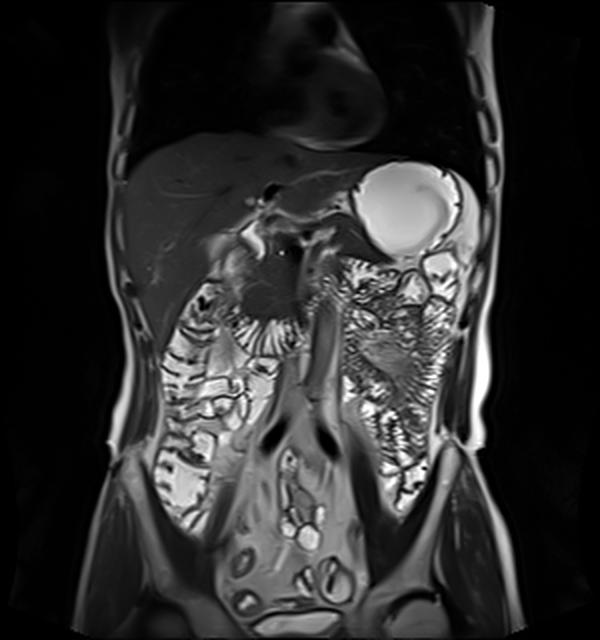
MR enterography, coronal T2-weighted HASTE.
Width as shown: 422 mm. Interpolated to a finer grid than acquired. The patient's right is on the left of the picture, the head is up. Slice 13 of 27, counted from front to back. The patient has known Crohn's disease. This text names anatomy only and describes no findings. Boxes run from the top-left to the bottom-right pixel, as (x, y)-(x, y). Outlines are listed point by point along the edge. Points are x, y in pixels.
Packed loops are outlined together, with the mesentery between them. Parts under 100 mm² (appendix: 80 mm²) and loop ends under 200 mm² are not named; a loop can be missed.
This slice shows the stomach on both sides, the duodenum on both sides, the small intestine on both sides, the cecum on the right side, the ascending colon on the right side, the transverse colon on both sides, the descending colon on the left side and the sigmoid colon.
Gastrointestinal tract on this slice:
- Stomach: box (220, 238)-(257, 279); box (348, 158)-(463, 261)
- Duodenum: outline (338, 254) (357, 256) (365, 260) (365, 265) (357, 274) (355, 289) (343, 313) (331, 303) (322, 305) (309, 322) (307, 343) (301, 349) (290, 351) (283, 357) (248, 355) (236, 345) (232, 332) (225, 325) (214, 325) (206, 315) (210, 284) (221, 282) (227, 288) (227, 297) (250, 316) (260, 320) (272, 316) (297, 318) (314, 289) (314, 282) (322, 274) (338, 269); outline (252, 220) (259, 222) (259, 233) (267, 244) (267, 253) (259, 261) (254, 257) (252, 248) (238, 235)
- Small intestine: outline (256, 354) (281, 358) (275, 395) (253, 425) (240, 427) (231, 434) (227, 443) (217, 446) (208, 465) (206, 458) (195, 447) (190, 447) (192, 442) (188, 439) (202, 425) (202, 420) (199, 417) (182, 419) (180, 408) (198, 397) (204, 380) (210, 376) (227, 376) (248, 356); outline (226, 578) (236, 592) (257, 590) (263, 600) (261, 607) (251, 615) (238, 615) (230, 607) (232, 602) (224, 591); box (230, 548)-(257, 577); outline (284, 448) (293, 448) (299, 456) (295, 483) (316, 504) (325, 506) (325, 519) (319, 526) (321, 545) (315, 551) (304, 551) (278, 529) (278, 458), excluding the area inside outline (294, 492) (299, 492) (301, 494) (301, 501) (299, 503) (294, 503); box (292, 564)-(313, 597); outline (366, 260) (398, 270) (417, 270) (423, 274) (429, 293) (453, 306) (453, 323) (449, 328) (451, 347) (431, 404) (425, 457) (406, 467) (401, 472) (399, 487) (391, 489) (384, 487) (378, 473) (382, 459) (378, 444) (360, 419) (358, 408) (362, 398) (358, 395) (342, 401) (338, 381) (342, 314) (352, 299) (358, 274), excluding the area inside outline (372, 330) (389, 332) (393, 343) (405, 352) (405, 361) (395, 373) (388, 373) (378, 367) (360, 351) (360, 336)
- Cecum: outline (154, 484) (169, 484) (178, 490) (193, 490) (198, 496) (209, 488) (209, 495) (199, 502) (209, 512) (209, 519) (199, 535) (190, 535) (178, 523) (164, 507)
- Ascending colon: outline (174, 326) (196, 340) (211, 338) (213, 344) (209, 377) (201, 382) (197, 397) (179, 408) (182, 420) (201, 420) (201, 425) (187, 438) (191, 442) (189, 447) (195, 448) (209, 466) (211, 479) (201, 495) (193, 489) (178, 489) (163, 481) (156, 485) (152, 481) (152, 460) (160, 447) (164, 417) (160, 364)
- Transverse colon: outline (204, 282) (209, 282) (205, 315) (219, 328) (213, 336) (213, 343) (211, 337) (196, 339) (176, 325) (184, 306); outline (448, 246) (453, 248) (459, 265) (424, 267) (422, 273) (420, 269) (422, 256) (438, 248) (447, 248)
- Descending colon: outline (420, 458) (427, 460) (427, 473) (416, 493) (415, 485) (402, 483) (402, 472); outline (436, 266) (459, 266) (459, 287) (451, 303) (432, 295) (428, 289) (424, 268)
- Sigmoid colon: box (314, 556)-(355, 605); box (394, 484)-(417, 513)